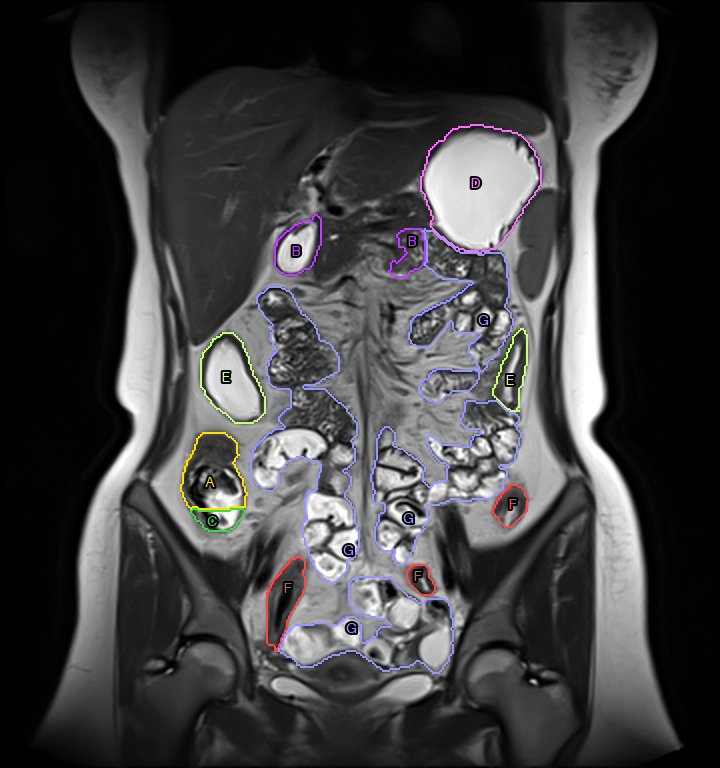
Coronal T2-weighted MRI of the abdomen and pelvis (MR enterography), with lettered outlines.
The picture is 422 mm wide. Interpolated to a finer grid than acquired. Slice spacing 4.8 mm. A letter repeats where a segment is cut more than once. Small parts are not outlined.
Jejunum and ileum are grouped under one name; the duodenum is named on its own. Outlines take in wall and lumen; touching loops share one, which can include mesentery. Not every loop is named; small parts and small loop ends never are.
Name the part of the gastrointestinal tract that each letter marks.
A: ascending colon
B: duodenum
C: cecum
D: stomach
E: transverse colon
F: sigmoid colon
G: small intestine (jejunum and ileum)